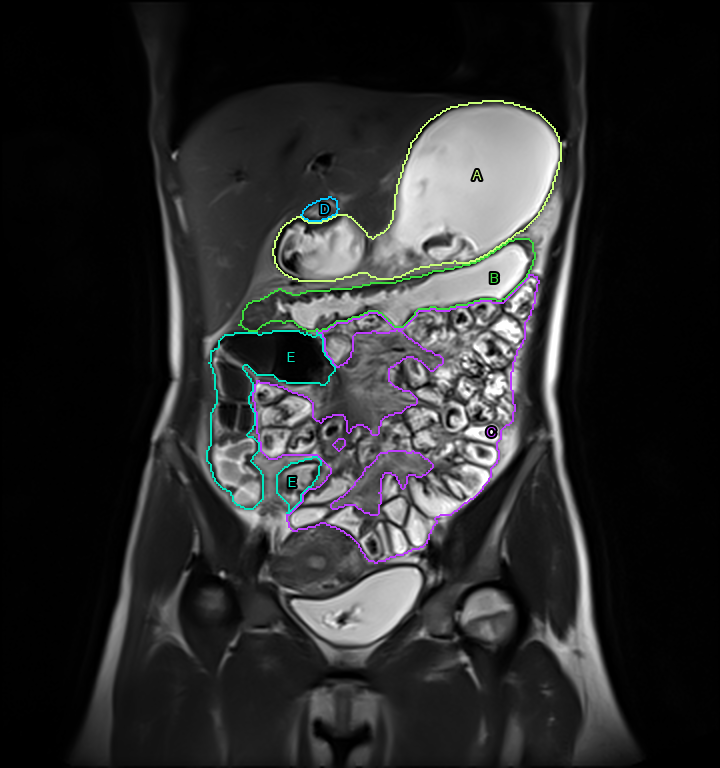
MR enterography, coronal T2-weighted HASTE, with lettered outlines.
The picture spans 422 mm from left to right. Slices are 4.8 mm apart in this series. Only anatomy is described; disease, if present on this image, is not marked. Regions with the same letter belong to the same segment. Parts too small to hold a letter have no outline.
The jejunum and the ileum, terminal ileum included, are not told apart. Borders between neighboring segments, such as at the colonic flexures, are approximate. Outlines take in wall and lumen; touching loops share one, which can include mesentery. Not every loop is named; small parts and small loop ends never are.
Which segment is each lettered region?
A: stomach
B: transverse colon
C: jejunum/ileum
D: duodenum
E: sigmoid colon